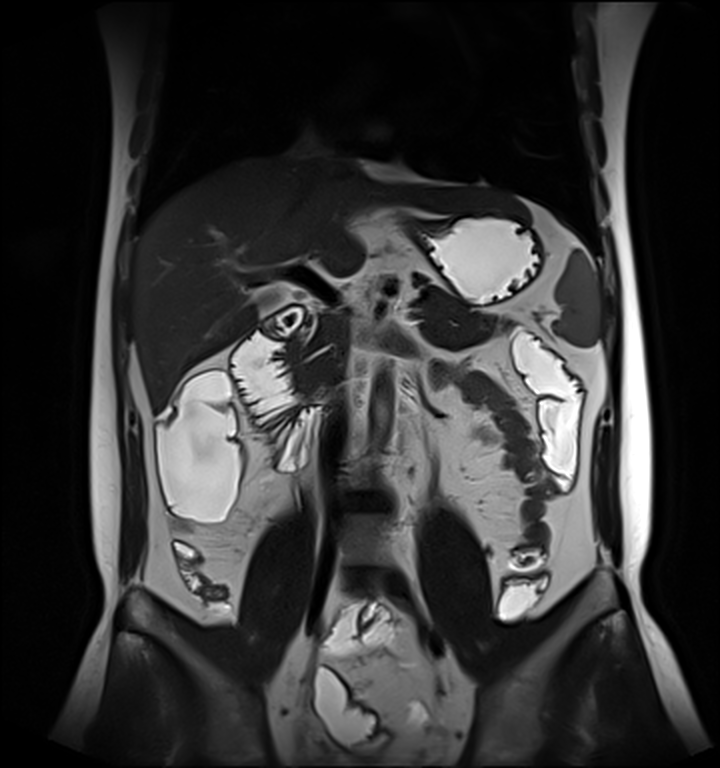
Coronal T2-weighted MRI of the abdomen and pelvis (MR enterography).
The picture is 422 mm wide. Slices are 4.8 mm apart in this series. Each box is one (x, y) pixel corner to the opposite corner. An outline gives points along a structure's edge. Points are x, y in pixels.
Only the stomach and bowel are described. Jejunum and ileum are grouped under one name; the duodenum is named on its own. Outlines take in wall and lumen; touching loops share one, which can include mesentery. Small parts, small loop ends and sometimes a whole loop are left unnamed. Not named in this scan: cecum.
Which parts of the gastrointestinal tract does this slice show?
Seen on this image: the stomach on the left side, the duodenum on the right side, the small intestine on both sides, the ascending colon on the right side, the descending colon on the left side, the sigmoid colon and the rectum.
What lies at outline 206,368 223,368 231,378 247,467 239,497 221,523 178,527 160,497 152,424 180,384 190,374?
Ascending colon.
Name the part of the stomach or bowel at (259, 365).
Duodenum.
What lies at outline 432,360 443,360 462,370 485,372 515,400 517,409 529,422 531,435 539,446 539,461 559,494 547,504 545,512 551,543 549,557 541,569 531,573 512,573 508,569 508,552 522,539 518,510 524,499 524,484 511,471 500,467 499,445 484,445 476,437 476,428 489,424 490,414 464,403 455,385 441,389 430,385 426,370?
Small intestine.
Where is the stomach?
Box (408, 212) to (545, 307).